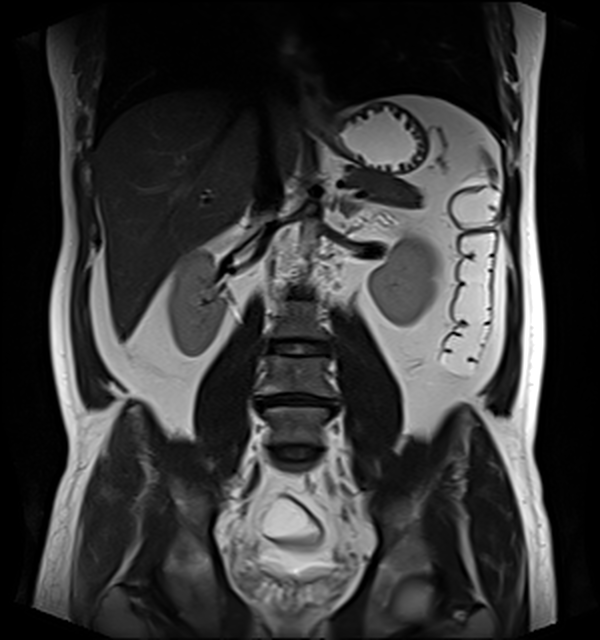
Coronal T2-weighted single-shot (HASTE) MR enterography.
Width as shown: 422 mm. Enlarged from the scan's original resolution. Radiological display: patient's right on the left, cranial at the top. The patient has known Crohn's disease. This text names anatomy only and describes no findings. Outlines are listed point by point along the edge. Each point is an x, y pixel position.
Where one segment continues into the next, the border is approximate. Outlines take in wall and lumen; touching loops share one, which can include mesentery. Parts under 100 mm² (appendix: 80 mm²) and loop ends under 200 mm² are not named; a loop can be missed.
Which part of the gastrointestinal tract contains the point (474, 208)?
Descending colon.
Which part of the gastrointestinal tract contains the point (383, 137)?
Stomach.
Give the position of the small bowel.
Outline (364, 210) (371, 212) (372, 216) (376, 212) (389, 212) (397, 223) (385, 229) (371, 223) (364, 225) (358, 219) (360, 212).
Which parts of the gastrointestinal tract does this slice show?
The slice passes through the stomach to the left of the midline, the small bowel to the left of the midline, the descending colon to the left of the midline and the rectum.